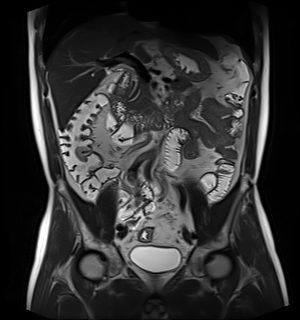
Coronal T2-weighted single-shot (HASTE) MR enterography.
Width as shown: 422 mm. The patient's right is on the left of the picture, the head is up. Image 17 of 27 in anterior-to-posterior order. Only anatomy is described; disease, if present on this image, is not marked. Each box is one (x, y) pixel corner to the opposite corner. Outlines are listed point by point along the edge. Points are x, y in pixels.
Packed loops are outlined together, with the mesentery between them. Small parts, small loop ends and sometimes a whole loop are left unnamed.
Seen on this image: the stomach, the duodenum on both sides of the midline, the jejunum/ileum on both sides of the midline, the cecum on the patient's right, the ascending colon on the patient's right, the descending colon on the patient's left and the sigmoid colon.
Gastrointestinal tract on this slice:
- Stomach: outline 162,42 169,42 183,49 193,51 201,56 209,66 209,74 206,80 196,82 180,74 160,50 160,44
- Duodenum: outline 125,71 128,71 130,74 130,82 128,87 125,89 121,99 131,113 140,113 145,116 151,116 160,108 162,101 171,94 179,94 184,97 182,101 183,106 173,115 172,126 167,129 143,131 138,124 132,120 119,121 112,113 110,97 118,79
- Jejunum/ileum: outline 109,164 110,164 107,166 109,168 115,166 124,172 124,178 119,187 132,196 130,204 133,207 138,205 141,198 140,189 146,181 148,181 152,186 156,186 159,190 159,193 155,198 155,210 150,213 147,218 141,220 135,229 130,229 123,221 117,217 119,207 117,186 105,184 99,190 96,198 91,200 86,197 79,184 101,166 107,166; outline 84,147 90,147 93,150 92,153 86,157 82,156 80,153 81,149; outline 108,112 110,112 119,122 132,121 137,124 142,131 140,133 140,137 135,142 128,145 120,145 114,142 110,136 110,132 105,126; outline 195,92 199,94 201,100 211,97 223,105 233,108 232,115 239,119 242,123 241,136 234,143 237,158 235,163 230,158 221,156 213,148 206,147 202,141 198,138 196,142 199,155 193,159 187,159 183,156 179,167 174,171 168,171 163,165 165,137 169,130 168,129 174,125 175,113 184,106 183,101 185,98, excluding the area inside outline 200,105 200,110 199,111 199,115 200,116 200,117 202,119 205,120 211,126 211,127 206,122 205,122 202,120 199,120 198,119 190,117 190,116 189,115 190,113 192,111 195,110; box (199, 163) to (235, 200)
- Cecum: outline 94,151 102,156 102,164 80,183 75,182 63,160 67,160 75,154 80,154 82,157 86,158
- Ascending colon: outline 122,72 112,91 107,95 109,97 109,102 100,107 100,112 90,126 91,134 84,137 92,140 90,146 84,146 80,149 79,153 75,153 67,159 62,159 60,157 61,154 58,145 59,133 61,133 67,127 68,121 73,112 93,91 95,93 101,92 107,95 106,92 107,84
- Descending colon: outline 220,157 224,157 225,158 230,159 234,163 234,166 231,163 229,163 228,162 223,162 222,163 220,163 218,165 218,166 216,165 214,163 214,161 217,158 219,158; outline 230,52 235,52 238,54 240,58 247,65 250,73 249,84 241,104 241,107 243,109 243,115 240,118 233,115 234,108 232,105 226,102 224,96 225,94 231,92 238,84 234,71 223,69 221,66 222,58
- Sigmoid colon: box (137, 227) to (154, 242)